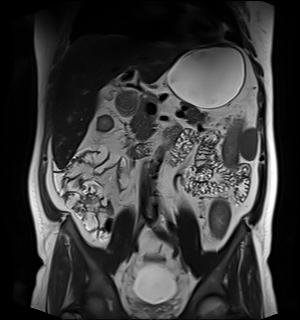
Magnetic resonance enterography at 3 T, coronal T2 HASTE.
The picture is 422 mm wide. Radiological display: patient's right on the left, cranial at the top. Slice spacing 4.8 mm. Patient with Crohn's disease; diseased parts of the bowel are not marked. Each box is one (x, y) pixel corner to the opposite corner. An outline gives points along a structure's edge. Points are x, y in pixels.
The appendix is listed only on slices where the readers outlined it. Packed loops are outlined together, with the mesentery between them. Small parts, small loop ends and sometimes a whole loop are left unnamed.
This slice shows the stomach, the duodenum on both sides, the small intestine (jejunum and ileum) on both sides, the ascending colon on the right side, the descending colon on the left side and the sigmoid colon.
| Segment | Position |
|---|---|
| stomach | box (166, 44) to (245, 109) |
| duodenum | box (115, 91) to (137, 115); outline 124,123 126,124 127,134 132,140 134,140 134,142 133,143 131,143 128,146 125,146 126,145 126,140 125,139 125,133 124,132 125,131 125,126 124,125; box (127, 142) to (153, 160); outline 175,125 179,125 182,131 169,150 164,145 163,134 166,129 |
| small intestine (jejunum and ileum) | outline 101,144 109,152 118,156 123,156 127,159 129,183 123,191 119,190 116,165 114,167 107,168 100,174 94,174 91,167 81,161 75,160 64,173 65,177 69,179 79,174 85,174 88,178 94,179 102,186 102,193 110,200 113,209 111,210 112,214 107,215 108,218 112,219 112,227 106,241 100,241 85,229 82,222 76,216 75,212 66,206 62,197 58,196 53,186 52,177 53,160 55,160 54,163 60,170 63,166 66,166 69,163 69,158 78,151 85,147 98,149, not counting the area inside outline 97,202 98,203 100,203 100,204 96,207 96,213 96,209 95,208 95,206 94,205; outline 184,128 192,128 199,131 202,131 205,128 219,130 222,137 216,145 216,149 223,163 231,170 236,169 243,162 246,162 251,166 252,173 250,176 248,197 243,204 237,205 232,201 231,194 232,189 229,190 226,197 204,196 202,198 199,198 185,191 179,180 180,169 186,164 192,165 194,163 198,145 196,143 192,147 183,160 179,161 175,165 171,165 169,163 170,150, not counting the area inside outline 214,173 220,174 220,175 221,176 221,180 220,181 213,181 212,180 210,180 212,178 |
| ascending colon | box (97, 115) to (113, 132) |
| descending colon | box (208, 197) to (231, 226); box (221, 117) to (245, 169) |
| sigmoid colon | outline 144,252 150,252 164,257 168,264 166,265 153,262 150,260 141,260 141,255; box (208, 221) to (227, 241) |